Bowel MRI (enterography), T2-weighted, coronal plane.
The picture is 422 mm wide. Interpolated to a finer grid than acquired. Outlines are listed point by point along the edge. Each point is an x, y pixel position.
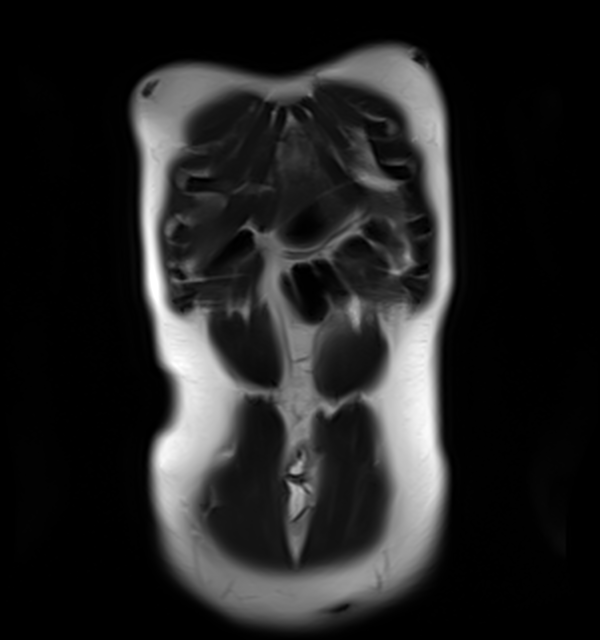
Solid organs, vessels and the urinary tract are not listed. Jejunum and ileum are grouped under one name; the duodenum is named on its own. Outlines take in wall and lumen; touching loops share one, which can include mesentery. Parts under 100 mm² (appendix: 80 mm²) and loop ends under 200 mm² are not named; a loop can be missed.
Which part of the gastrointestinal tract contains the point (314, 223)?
Stomach.
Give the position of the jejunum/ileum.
Outline (298, 448) (305, 448) (309, 458) (305, 472) (309, 488) (309, 507) (297, 519) (290, 519) (286, 511) (288, 492) (284, 485) (284, 474) (288, 462).
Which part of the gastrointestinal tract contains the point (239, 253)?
Transverse colon.
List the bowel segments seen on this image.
Seen on this image: the stomach, the jejunum/ileum and the transverse colon on both sides.